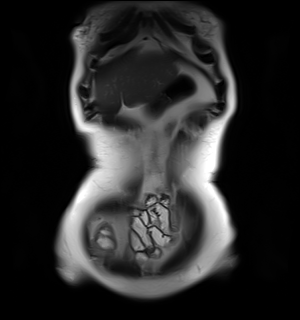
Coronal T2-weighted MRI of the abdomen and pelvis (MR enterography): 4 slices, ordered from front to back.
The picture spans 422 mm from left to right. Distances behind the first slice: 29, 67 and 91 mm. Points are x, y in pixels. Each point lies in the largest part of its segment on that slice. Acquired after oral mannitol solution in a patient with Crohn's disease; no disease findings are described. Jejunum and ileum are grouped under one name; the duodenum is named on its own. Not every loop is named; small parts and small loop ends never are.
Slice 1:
Stomach (183, 86), small bowel (164, 211).
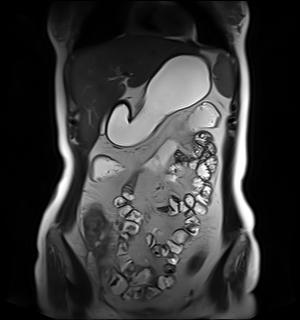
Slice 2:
Stomach (182, 81), small bowel (203, 167), cecum (92, 232), ascending colon (95, 215), transverse colon (206, 115), sigmoid colon (193, 266).
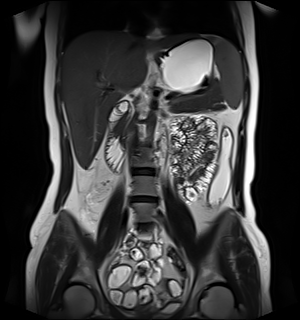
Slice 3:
Stomach (184, 68), duodenum (115, 154), small bowel (209, 175), descending colon (219, 187), sigmoid colon (172, 286).
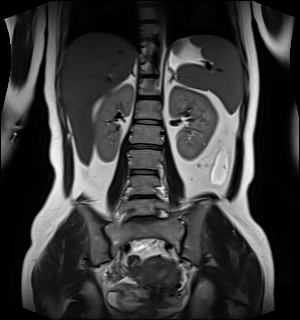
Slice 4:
Stomach (189, 53), small bowel (114, 277), descending colon (219, 172), sigmoid colon (131, 261).
Course from stomach to rectum: stomach on slices 1, 2, 3 and 4; duodenum on slice 3; small bowel on slices 1, 2, 3 and 4; cecum on slice 2; ascending colon on slice 2; transverse colon on slice 2; descending colon on slices 3 and 4; sigmoid colon on slices 2, 3 and 4.